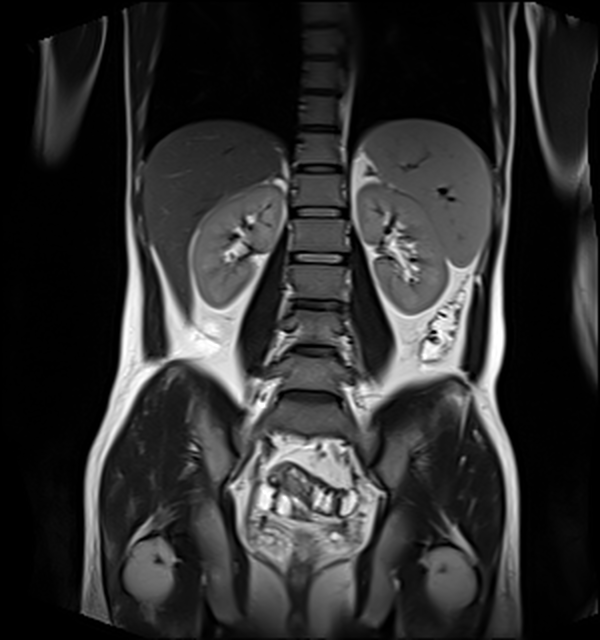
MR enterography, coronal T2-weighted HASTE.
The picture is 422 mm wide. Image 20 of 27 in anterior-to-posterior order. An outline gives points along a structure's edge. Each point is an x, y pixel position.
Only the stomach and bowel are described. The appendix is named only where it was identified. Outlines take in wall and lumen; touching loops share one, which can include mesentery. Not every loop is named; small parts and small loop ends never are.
Seen on this image: the small intestine, the ascending colon on the patient's right, the descending colon on the patient's left and the sigmoid colon.
Gastrointestinal tract on this slice:
- Small intestine: outline 262,464 271,464 267,479 272,486 297,498 305,506 305,519 290,521 273,511 262,511 256,505 256,488 262,479
- Ascending colon: outline 206,318 213,320 219,332 219,349 215,355 204,355 194,347 194,340 204,327
- Descending colon: outline 462,282 467,286 467,297 459,316 455,341 437,363 422,367 418,359 418,342 426,333 428,320
- Sigmoid colon: outline 282,462 295,462 334,488 355,488 361,496 357,509 347,517 326,517 308,511 297,497 270,483 268,474